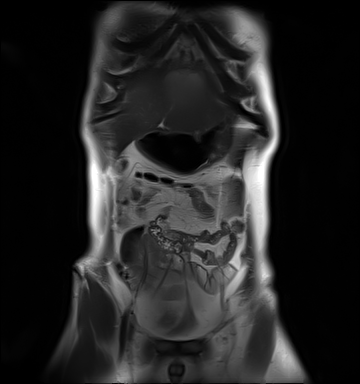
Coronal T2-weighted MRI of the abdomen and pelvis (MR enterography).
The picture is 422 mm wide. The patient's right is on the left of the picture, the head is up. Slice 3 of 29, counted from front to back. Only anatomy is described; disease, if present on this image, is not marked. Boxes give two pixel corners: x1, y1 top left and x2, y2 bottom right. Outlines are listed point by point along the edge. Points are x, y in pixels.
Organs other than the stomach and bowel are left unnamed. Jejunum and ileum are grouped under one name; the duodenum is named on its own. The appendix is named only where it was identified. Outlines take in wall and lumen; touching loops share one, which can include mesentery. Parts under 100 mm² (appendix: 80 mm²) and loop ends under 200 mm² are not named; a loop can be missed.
The slice passes through the stomach on both sides of the midline, the small intestine on both sides of the midline and the transverse colon.
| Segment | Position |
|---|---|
| stomach | box x1=137 y1=123 x2=232 y2=173 |
| small intestine | outline 166,206 170,206 170,210 165,221 165,230 178,230 188,234 198,234 203,230 208,230 213,233 220,228 222,221 229,223 237,220 242,224 242,230 237,235 237,245 230,259 230,262 237,271 220,291 208,293 193,278 183,276 172,279 163,277 150,262 145,266 145,275 136,290 131,290 120,276 119,274 123,267 125,267 121,258 121,241 124,234 132,228 143,225 147,226 150,221 159,215, not counting the area inside outline 224,239 226,239 226,243 222,252 218,255 216,255 209,248 204,247 205,244 216,245; outline 133,188 137,189 142,195 147,194 152,188 157,189 157,191 150,198 149,201 142,206 145,209 145,215 143,217 137,213 139,202 134,201 131,198; outline 194,187 202,192 204,200 214,209 215,215 212,220 203,218 193,206 192,200 186,191 190,191 |
| transverse colon | outline 137,170 152,173 158,177 167,176 175,181 188,182 192,184 193,187 190,190 174,189 157,181 139,179 134,175 |